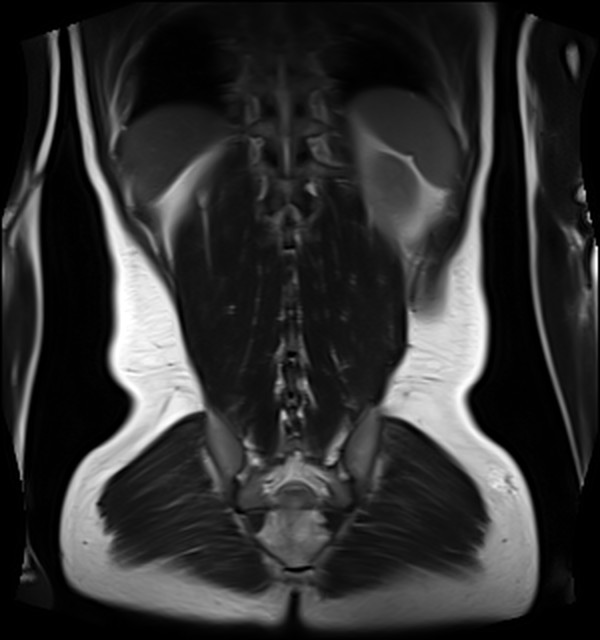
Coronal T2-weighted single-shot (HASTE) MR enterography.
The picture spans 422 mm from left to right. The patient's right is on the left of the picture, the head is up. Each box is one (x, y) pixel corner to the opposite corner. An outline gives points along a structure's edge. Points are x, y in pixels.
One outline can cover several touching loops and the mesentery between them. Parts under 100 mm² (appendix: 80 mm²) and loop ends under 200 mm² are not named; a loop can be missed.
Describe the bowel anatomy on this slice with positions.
None of the segments from stomach to rectum is seen here.